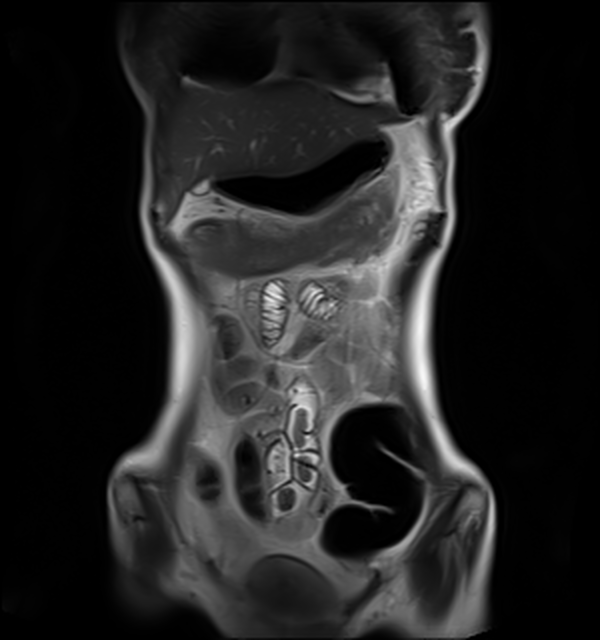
Bowel MRI (enterography), T2-weighted, coronal plane.
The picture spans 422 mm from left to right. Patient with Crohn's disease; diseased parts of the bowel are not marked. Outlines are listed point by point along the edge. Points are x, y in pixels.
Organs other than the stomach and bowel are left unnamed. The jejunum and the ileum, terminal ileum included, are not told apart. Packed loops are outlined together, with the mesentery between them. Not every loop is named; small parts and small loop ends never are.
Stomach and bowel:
- Stomach: outline 372,130 387,134 393,142 393,153 385,169 313,215 286,215 242,205 210,187 216,176 248,172 279,176 305,170 337,152 350,140
- Small intestine: outline 224,316 235,318 241,328 241,343 233,353 226,353 224,347 220,329; outline 366,272 377,274 377,291 351,303 373,310 381,300 397,316 397,341 375,353 395,370 399,391 387,399 374,397 364,383 357,359 336,359 328,355 328,360 347,368 353,376 353,393 349,401 336,407 327,417 322,417 324,396 315,388 319,398 319,471 331,486 331,505 319,517 310,515 305,507 296,507 281,519 268,517 265,521 258,521 244,511 236,491 234,448 244,435 248,422 263,414 266,408 263,403 258,403 243,413 230,413 224,405 224,396 238,384 255,382 266,394 281,400 279,421 283,424 288,411 286,388 300,374 316,387 308,362 324,345 322,339 305,355 295,359 288,357 298,336 314,323 298,307 296,296 300,286 306,280 323,282 330,278 341,278 355,284, minus the area inside outline 256,442 259,442 259,445 263,448 261,463 263,464 263,471 265,472 265,487 267,488 267,497 265,499 262,486 260,485 260,474 262,473 262,470 260,469 260,448; outline 274,278 281,278 287,286 289,315 277,345 273,349 264,349 260,345 258,310 246,305 244,290 261,286
- Cecum: outline 202,458 215,462 221,470 221,491 213,503 202,501 196,487 196,468
- Transverse colon: outline 382,180 391,182 395,188 393,229 383,249 377,253 365,257 340,257 329,265 315,261 307,265 300,263 293,271 277,275 246,275 232,279 208,269 186,247 186,230 198,218 211,216 224,222 247,222 266,232 291,234 329,220 334,212 363,198
- Sigmoid colon: outline 364,404 401,406 415,455 427,468 427,471 407,468 421,482 423,497 421,509 401,541 367,559 340,559 328,555 320,547 320,534 330,512 344,504 357,504 372,510 388,509 385,505 350,497 330,465 330,432 336,420 344,412, minus the area inside outline 384,452 387,452 388,454 393,454 393,455 395,456 395,457 397,458 401,463 398,463 395,459 392,459 389,455 386,455